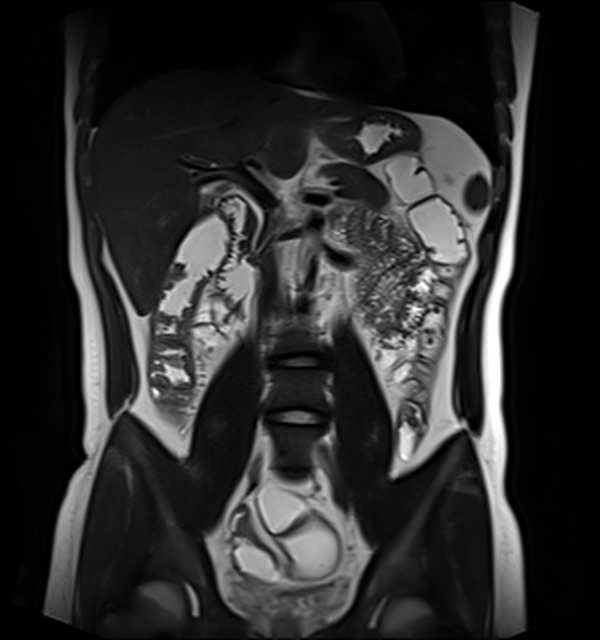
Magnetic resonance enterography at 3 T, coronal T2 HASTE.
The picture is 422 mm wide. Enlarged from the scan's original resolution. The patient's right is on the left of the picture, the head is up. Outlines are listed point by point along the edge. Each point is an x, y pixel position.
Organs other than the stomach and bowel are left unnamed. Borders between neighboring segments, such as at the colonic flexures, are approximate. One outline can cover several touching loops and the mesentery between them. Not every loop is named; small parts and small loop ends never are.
The stomach lies at outline 378,110 411,118 421,130 419,149 411,153 396,153 375,163 360,163 342,155 338,150 348,143 350,126.
Duodenum, 2 separate parts: outline 228,192 241,194 255,216 251,247 259,266 255,282 257,313 249,319 226,303 214,283 228,243 228,224 216,209 216,204 218,198; outline 350,206 357,209 354,209 351,212 351,215 345,224 347,241 338,243 337,241 334,241 334,238 332,237 330,224 342,210 345,210.
The small intestine (jejunum and ileum) lies in 3 separate regions: outline 210,294 219,294 247,325 225,343 206,349 190,337 188,326 196,304; outline 240,504 249,508 251,529 257,539 277,556 283,566 283,577 275,583 266,583 251,575 244,575 232,565 228,520 234,508; outline 354,204 387,214 407,228 417,245 423,248 435,272 429,301 417,330 417,347 411,356 413,377 419,386 417,391 406,391 403,385 392,381 390,370 382,367 374,357 372,334 354,313 354,276 362,263 362,256 344,243 348,241 346,224 352,212 358,209.
Cecum: outline 152,384 163,384 168,388 189,392 189,403 185,410 187,421 183,433 160,413 148,391.
The ascending colon occupies outline 210,210 217,210 225,220 227,243 215,273 199,294 187,326 195,385 191,393 163,383 152,383 148,389 148,318 156,307 180,238 196,218.
Transverse colon: outline 396,154 417,154 433,178 433,189 409,205 404,205 396,197 384,173 386,160.
The descending colon lies at outline 432,190 443,196 463,218 471,257 455,284 455,293 447,310 447,341 431,384 427,429 413,455 409,459 400,459 396,451 396,414 400,402 422,387 414,369 414,354 418,349 420,324 438,281 434,266 406,219 406,208.
The sigmoid colon is seen at outline 268,482 301,494 309,509 313,510 285,548 285,553 264,531 254,505 258,488.
The rectum is seen at outline 312,512 321,514 339,534 341,561 327,577 294,579 286,571 286,548.